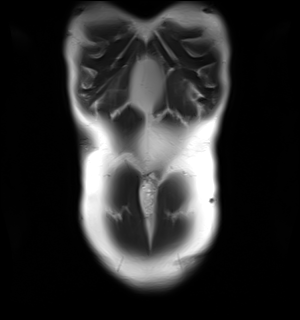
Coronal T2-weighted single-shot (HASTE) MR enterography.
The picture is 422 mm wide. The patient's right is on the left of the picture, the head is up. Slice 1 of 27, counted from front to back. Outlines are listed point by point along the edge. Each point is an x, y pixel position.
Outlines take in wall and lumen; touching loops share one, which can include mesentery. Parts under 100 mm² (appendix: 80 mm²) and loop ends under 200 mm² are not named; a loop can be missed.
None of the segments from stomach to rectum is seen here.